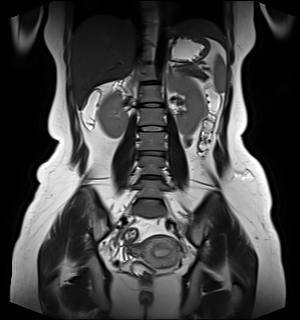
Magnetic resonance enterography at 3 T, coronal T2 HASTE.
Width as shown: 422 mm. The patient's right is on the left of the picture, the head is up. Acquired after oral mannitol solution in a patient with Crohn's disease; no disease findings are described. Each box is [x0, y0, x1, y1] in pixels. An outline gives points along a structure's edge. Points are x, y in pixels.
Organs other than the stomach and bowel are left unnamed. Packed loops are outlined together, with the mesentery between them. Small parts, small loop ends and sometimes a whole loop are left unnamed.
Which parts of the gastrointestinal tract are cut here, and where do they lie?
Seen on this image: the stomach to the left of the midline, the duodenum to the right of the midline, the small intestine to the right of the midline, the ascending colon to the right of the midline, the transverse colon to the right of the midline, the descending colon to the left of the midline, the sigmoid colon and the rectum.
The stomach occupies box [169, 35, 210, 62].
The duodenum occupies box [111, 80, 126, 91].
The small intestine occupies outline 114,228 117,229 117,232 115,235 117,242 120,245 126,247 125,251 131,256 129,260 124,261 122,263 117,259 114,261 112,260 112,250 107,246 108,242 110,240 109,234.
The ascending colon lies at box [81, 102, 97, 131].
The transverse colon occupies box [88, 88, 101, 102].
The descending colon lies at outline 207,84 210,84 215,92 220,94 221,105 218,110 216,116 217,117 215,119 215,126 212,133 210,146 207,149 208,151 205,154 204,158 202,159 196,153 196,143 199,137 202,121 207,116 206,114 208,111 206,96 207,93 205,91.
The sigmoid colon occupies box [121, 227, 139, 244].
Rectum: box [130, 261, 156, 277].